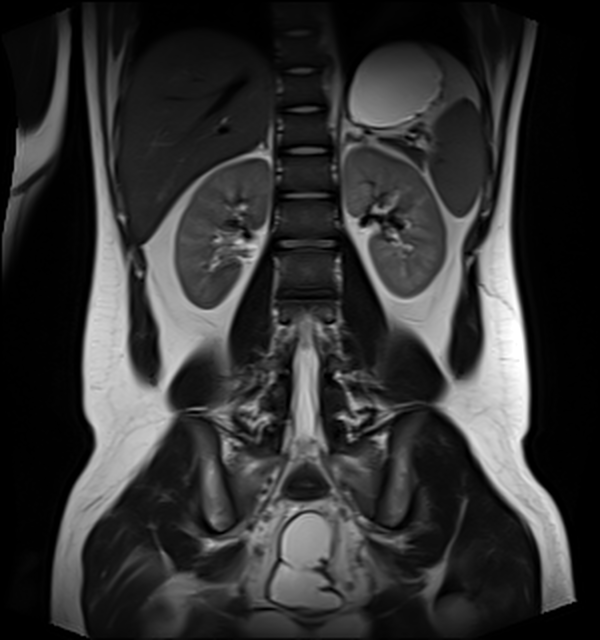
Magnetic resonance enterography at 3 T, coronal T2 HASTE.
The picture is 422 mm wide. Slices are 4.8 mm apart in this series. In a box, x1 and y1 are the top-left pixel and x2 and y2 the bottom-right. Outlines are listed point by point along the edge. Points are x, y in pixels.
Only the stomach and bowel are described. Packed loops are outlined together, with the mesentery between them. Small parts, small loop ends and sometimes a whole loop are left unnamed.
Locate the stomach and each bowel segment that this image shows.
The stomach is seen at box x1=344 y1=38 x2=445 y2=129.
The rectum lies at box x1=262 y1=510 x2=343 y2=617.